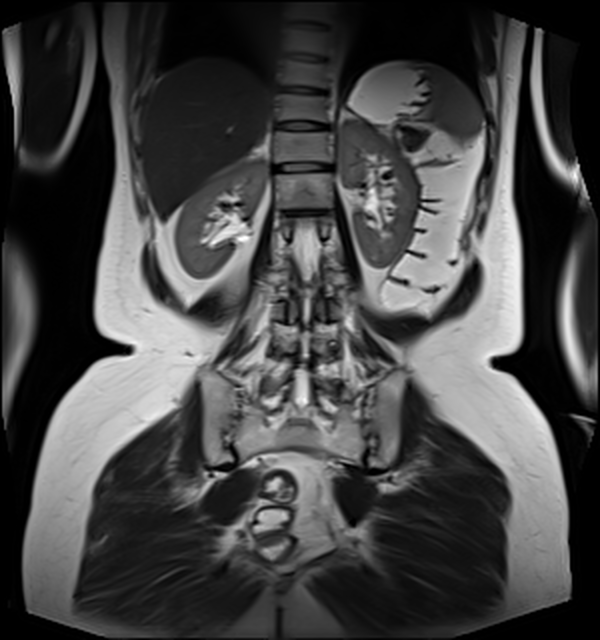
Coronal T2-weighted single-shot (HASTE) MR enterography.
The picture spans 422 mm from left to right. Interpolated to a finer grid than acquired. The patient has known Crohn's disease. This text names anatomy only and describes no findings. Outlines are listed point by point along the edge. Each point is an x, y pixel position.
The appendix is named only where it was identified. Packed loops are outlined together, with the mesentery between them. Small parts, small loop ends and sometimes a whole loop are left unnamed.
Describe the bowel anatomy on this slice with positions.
The slice passes through the stomach on the left side, the descending colon on the left side and the rectum.
Stomach: outline 390,58 407,58 423,66 431,93 429,101 417,115 406,117 393,127 374,127 350,113 344,107 344,100 354,80 366,68.
The descending colon occupies outline 432,132 445,132 462,146 469,146 479,138 485,146 461,238 461,255 447,285 421,307 388,311 380,301 378,288 412,237 412,220 420,193 414,156.
The rectum is seen at outline 270,470 285,470 297,482 297,495 289,504 295,510 289,533 297,538 297,545 295,551 287,554 285,563 274,563 262,555 248,529 254,512 260,506 272,503 260,497 264,474.